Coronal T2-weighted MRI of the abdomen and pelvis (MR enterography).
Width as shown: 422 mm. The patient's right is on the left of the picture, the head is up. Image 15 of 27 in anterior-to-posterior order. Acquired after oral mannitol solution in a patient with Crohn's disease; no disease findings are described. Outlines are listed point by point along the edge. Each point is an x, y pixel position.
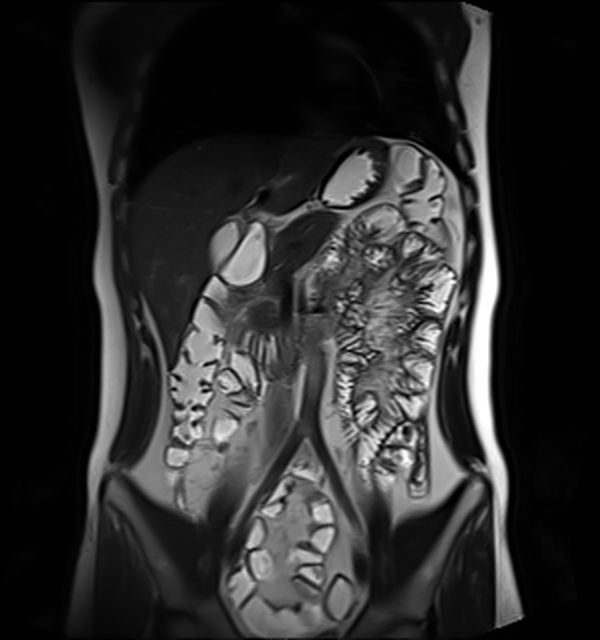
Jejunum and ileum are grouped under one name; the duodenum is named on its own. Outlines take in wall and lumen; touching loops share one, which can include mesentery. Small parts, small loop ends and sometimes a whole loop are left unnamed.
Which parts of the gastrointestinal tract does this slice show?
Seen on this image: the stomach on the patient's left, the duodenum on both sides of the midline, the small intestine (jejunum and ileum) on both sides of the midline, the appendix on the patient's right, the ascending colon on the patient's right, the transverse colon on the patient's left, the descending colon on the patient's left and the sigmoid colon on the patient's left.
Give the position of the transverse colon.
Outline (394, 144) (413, 144) (429, 156) (429, 161) (423, 166) (419, 177) (404, 187) (399, 195) (394, 191) (394, 174) (390, 161) (390, 148).
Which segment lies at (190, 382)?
Ascending colon.
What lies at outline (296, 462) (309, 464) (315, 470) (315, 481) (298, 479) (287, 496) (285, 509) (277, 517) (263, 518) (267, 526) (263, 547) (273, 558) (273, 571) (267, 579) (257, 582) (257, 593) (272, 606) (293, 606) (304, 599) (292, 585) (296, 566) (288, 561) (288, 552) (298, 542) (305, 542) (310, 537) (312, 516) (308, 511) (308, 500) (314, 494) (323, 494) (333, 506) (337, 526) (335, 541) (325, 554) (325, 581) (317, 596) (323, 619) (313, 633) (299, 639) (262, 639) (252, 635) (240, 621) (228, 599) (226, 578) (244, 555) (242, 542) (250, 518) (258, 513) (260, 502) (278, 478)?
Small intestine (jejunum and ileum).